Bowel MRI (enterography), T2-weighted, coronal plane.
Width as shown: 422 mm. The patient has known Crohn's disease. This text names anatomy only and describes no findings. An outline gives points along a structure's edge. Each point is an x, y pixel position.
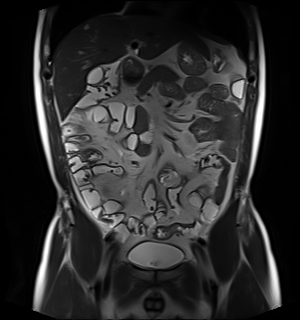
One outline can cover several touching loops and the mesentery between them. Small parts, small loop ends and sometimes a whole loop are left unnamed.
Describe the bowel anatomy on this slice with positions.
The stomach lies in 2 separate regions: outline 127,55 138,58 145,68 143,76 140,79 139,82 133,86 128,86 123,81 123,70 121,62 123,58; outline 180,44 186,44 189,47 191,47 203,59 205,62 205,71 203,73 199,75 191,75 181,69 177,59 177,48.
The small bowel lies in 5 separate regions: outline 87,148 97,149 101,152 103,157 99,163 110,163 112,165 120,165 124,168 125,174 123,176 117,176 111,172 105,172 93,177 91,182 104,200 115,199 121,202 123,204 122,211 125,213 127,218 134,216 140,219 148,212 142,200 142,193 148,181 154,181 157,193 156,198 165,203 167,211 166,214 161,217 155,226 149,230 145,235 142,236 131,233 123,242 120,242 115,238 116,233 103,222 95,218 86,206 73,180 71,172 72,173 77,169 90,169 92,167 89,160 84,161 81,157 78,156 81,151; outline 105,101 121,102 127,106 140,105 144,108 148,116 149,128 153,132 153,139 150,144 151,150 148,155 140,156 134,151 126,149 122,146 121,140 133,131 131,128 128,129 122,126 117,133 110,134 108,132 108,122 99,123 86,118 85,112 88,109 93,105 98,105; outline 167,164 171,165 180,175 183,176 182,182 176,187 167,188 158,181 157,176 159,171; outline 188,78 200,78 206,82 207,85 199,91 187,93 183,99 176,99 167,95 163,95 158,91 158,84 160,82 174,81 179,86 182,87 185,80; outline 213,84 223,84 226,86 228,96 225,100 234,103 240,110 242,115 238,141 235,147 235,160 232,162 229,159 225,159 229,165 229,173 226,178 224,195 219,204 215,217 210,223 204,223 200,219 200,209 189,202 188,194 199,186 206,185 209,188 207,195 214,196 218,178 225,170 217,154 223,155 219,151 219,146 222,141 217,139 213,141 198,142 188,128 199,117 208,117 214,121 220,119 219,117 209,114 197,107 198,98 203,93 208,92 209,87.
The cecum is seen at outline 76,155 79,158 81,158 84,162 89,161 90,162 87,166 77,168 72,172 67,163 67,159 71,159.
The ascending colon occupies outline 117,60 120,62 120,91 114,96 108,97 97,104 93,104 84,112 82,119 78,124 84,128 85,132 91,135 92,139 87,144 82,144 77,154 71,158 66,158 61,137 61,126 67,121 70,113 74,109 75,104 84,94 86,87 89,84 101,86 104,83 105,71 102,68 102,66 112,62 114,63.
The transverse colon lies at outline 216,50 218,50 225,57 226,60 221,71 217,73 213,71 212,64 209,60 209,57.
The descending colon is seen at outline 234,72 239,73 246,82 241,102 238,104 230,100 232,95 230,91 230,80 228,78 228,76.
The sigmoid colon lies in 2 separate regions: outline 196,218 198,218 203,224 194,238 181,235 179,232 175,232 167,239 156,239 153,237 153,232 157,226 168,226 175,222 188,224; outline 208,154 216,154 217,158 220,161 220,166 218,168 208,166 202,169 193,179 190,178 185,183 185,186 181,190 179,196 181,209 178,214 176,214 170,208 169,203 166,198 166,190 168,188 176,188 180,185 183,182 183,177 187,176 193,166 195,164 198,165 201,159 204,158.